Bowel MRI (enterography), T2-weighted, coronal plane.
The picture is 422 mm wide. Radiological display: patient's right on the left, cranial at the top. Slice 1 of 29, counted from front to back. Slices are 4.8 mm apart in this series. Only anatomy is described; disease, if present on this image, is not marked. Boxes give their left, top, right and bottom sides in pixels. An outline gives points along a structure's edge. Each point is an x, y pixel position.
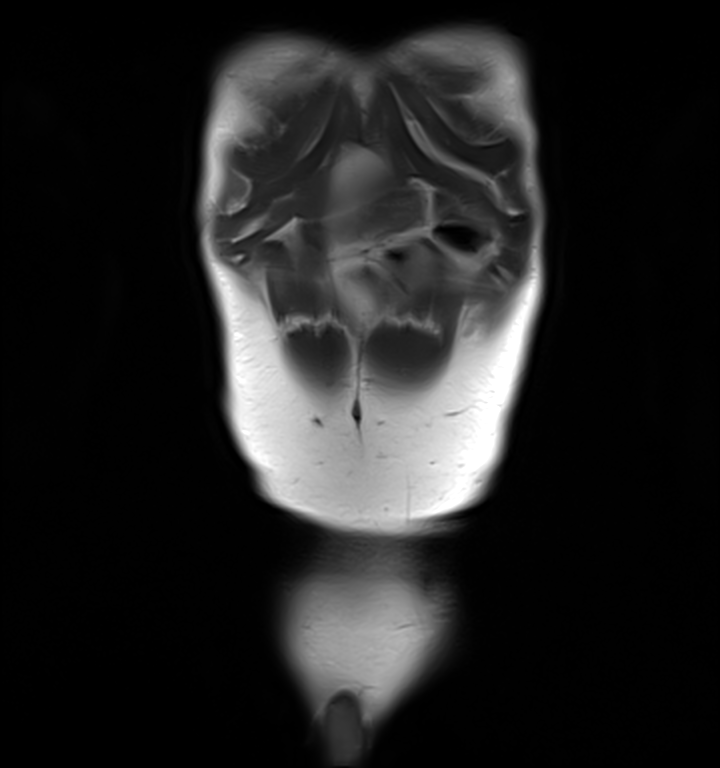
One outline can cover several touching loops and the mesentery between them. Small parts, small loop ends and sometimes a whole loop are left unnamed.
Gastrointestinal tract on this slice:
- Stomach: outline (416, 180) (427, 192) (429, 207) (423, 223) (389, 237) (351, 245) (334, 243) (330, 220) (336, 214)
- Transverse colon: box left=432, top=192, right=493, bottom=255